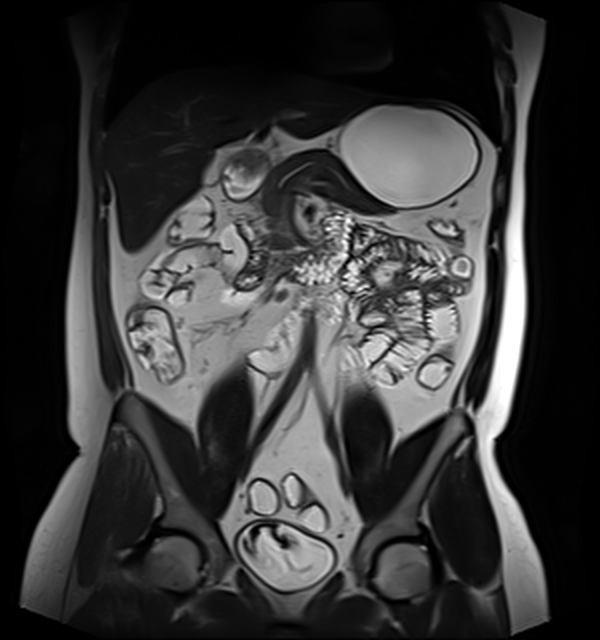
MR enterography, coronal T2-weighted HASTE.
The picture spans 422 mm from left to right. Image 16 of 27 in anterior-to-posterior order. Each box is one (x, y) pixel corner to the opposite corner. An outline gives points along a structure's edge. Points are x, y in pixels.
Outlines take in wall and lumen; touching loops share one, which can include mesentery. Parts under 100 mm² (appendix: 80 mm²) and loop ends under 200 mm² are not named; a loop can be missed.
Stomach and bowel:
- Stomach: outline 246,148 261,148 269,158 271,167 265,177 260,177 237,163 228,163 234,154; box (336, 102) to (481, 209)
- Duodenum: box (220, 164) to (263, 203); outline 332,206 345,208 357,222 351,240 351,255 337,277 327,285 302,287 285,275 274,275 264,258 274,254 291,256 313,252 320,243 318,222
- Small intestine: outline 238,218 249,218 259,224 267,248 267,255 263,258 263,291 255,299 239,307 222,303 220,298 226,282 215,267 194,267 181,276 182,280 193,282 191,299 183,305 174,307 163,299 150,301 140,293 138,276 158,250 189,250 200,244 217,242 222,230; outline 358,224 373,224 394,236 423,242 447,254 443,266 445,273 465,286 465,293 455,298 461,318 459,333 449,341 434,343 397,385 376,387 363,369 342,369 348,350 358,345 366,328 345,313 333,325 324,325 315,311 302,309 291,361 275,379 269,378 260,397 256,380 246,365 246,354 254,348 266,347 268,330 294,309 292,306 300,296 331,296 338,289 338,274 352,255 352,240, not counting the area inside outline 384,262 397,262 399,267 385,285 378,285 372,270
- Cecum: outline 170,316 173,318 175,339 179,342 179,349 185,358 185,373 177,381 164,385 158,381 151,369 144,369 136,361 128,344 139,346 148,338 169,336 174,331
- Ascending colon: outline 138,294 145,296 150,302 157,302 158,306 167,310 173,331 169,335 148,337 139,345 130,345 126,333 126,312 138,301; outline 204,224 211,224 213,231 199,245 189,249 174,249 166,243 168,232 187,232
- Transverse colon: box (166, 194) to (215, 233)
- Descending colon: box (416, 344) to (453, 389); box (426, 218) to (463, 247); outline 454,252 461,252 473,260 475,269 467,287 446,269 446,262
- Sigmoid colon: outline 288,472 297,474 313,497 327,510 331,523 325,533 314,535 306,531 300,525 298,510 290,509 283,501 281,509 269,517 260,517 246,511 246,486 250,480 265,478 279,490 280,480